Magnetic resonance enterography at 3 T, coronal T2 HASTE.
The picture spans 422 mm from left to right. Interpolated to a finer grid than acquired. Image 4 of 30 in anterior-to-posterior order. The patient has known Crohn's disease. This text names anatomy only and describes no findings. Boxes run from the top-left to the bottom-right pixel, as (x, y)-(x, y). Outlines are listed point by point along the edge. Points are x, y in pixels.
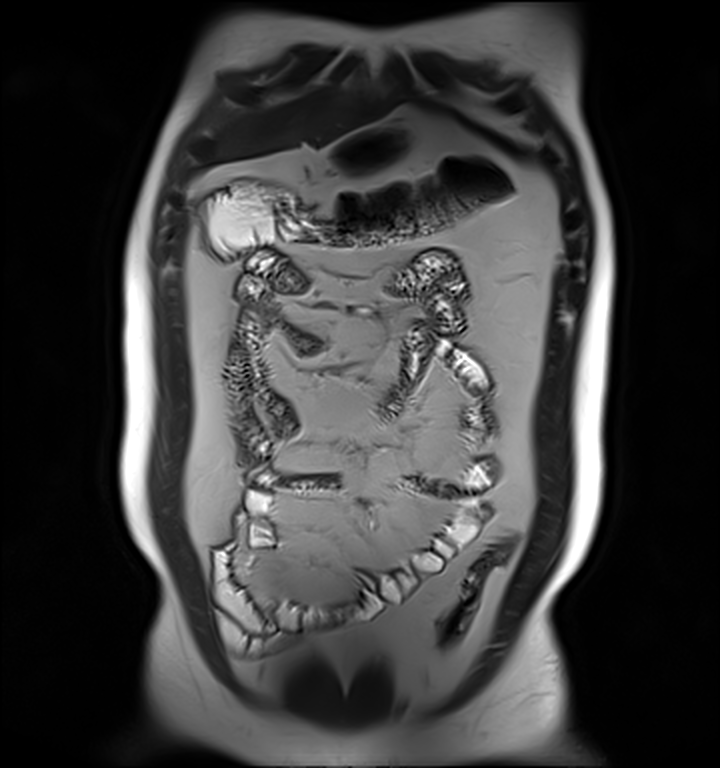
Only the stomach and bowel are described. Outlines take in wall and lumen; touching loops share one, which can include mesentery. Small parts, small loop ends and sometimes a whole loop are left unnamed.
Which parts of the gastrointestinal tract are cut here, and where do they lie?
The stomach lies at box (330, 126)-(413, 179).
The jejunum/ileum is seen at outline (260, 244) (285, 250) (291, 261) (311, 278) (311, 289) (305, 297) (281, 300) (281, 313) (290, 324) (327, 342) (327, 351) (311, 361) (296, 359) (281, 337) (276, 337) (261, 354) (269, 368) (267, 383) (293, 402) (301, 420) (301, 439) (280, 443) (273, 456) (273, 467) (280, 472) (339, 472) (343, 487) (315, 497) (278, 491) (269, 517) (277, 528) (279, 547) (260, 551) (249, 568) (249, 577) (244, 577) (238, 567) (233, 572) (238, 584) (252, 596) (274, 602) (291, 598) (321, 606) (353, 600) (358, 591) (354, 579) (358, 568) (379, 574) (405, 566) (408, 556) (427, 546) (432, 534) (442, 529) (444, 520) (454, 511) (453, 501) (414, 497) (400, 491) (396, 482) (418, 472) (428, 478) (459, 482) (462, 470) (472, 463) (458, 429) (460, 410) (470, 401) (460, 382) (449, 369) (434, 367) (397, 419) (382, 421) (376, 413) (376, 406) (398, 383) (400, 336) (412, 320) (424, 317) (417, 303) (400, 305) (384, 291) (384, 286) (394, 270) (422, 250) (443, 248) (453, 252) (467, 276) (471, 299) (465, 304) (467, 329) (459, 341) (485, 364) (495, 382) (491, 407) (499, 420) (499, 437) (479, 451) (491, 450) (501, 460) (503, 475) (483, 496) (493, 504) (495, 515) (481, 528) (477, 539) (450, 559) (439, 575) (428, 577) (403, 603) (384, 609) (367, 623) (346, 623) (329, 631) (306, 631) (282, 639) (273, 651) (259, 659) (234, 659) (222, 649) (214, 625) (208, 593) (208, 550) (230, 537) (230, 514) (240, 503) (244, 489) (242, 470) (234, 461) (236, 442) (228, 427) (222, 366) (240, 311) (230, 297) (232, 286) (242, 273) (242, 262), minus the area inside outline (242, 530) (243, 539) (246, 542) (249, 542) (253, 548) (249, 552) (249, 555) (245, 549) (238, 551) (238, 548) (234, 545) (238, 541) (238, 534).
The transverse colon lies at outline (450, 154) (475, 154) (493, 160) (511, 178) (515, 193) (503, 205) (488, 205) (454, 217) (437, 235) (405, 247) (384, 245) (352, 251) (296, 247) (276, 241) (275, 245) (260, 243) (248, 249) (239, 256) (235, 267) (212, 267) (200, 257) (202, 224) (194, 202) (214, 186) (227, 186) (238, 178) (283, 180) (305, 198) (316, 218) (331, 218) (338, 192) (371, 194) (394, 182) (417, 186).
Sigmoid colon: outline (510, 532) (519, 534) (519, 545) (511, 561) (503, 571) (487, 580) (479, 611) (463, 641) (451, 651) (440, 651) (436, 647) (436, 620) (445, 616) (458, 601) (460, 582) (468, 566) (490, 544) (499, 542).